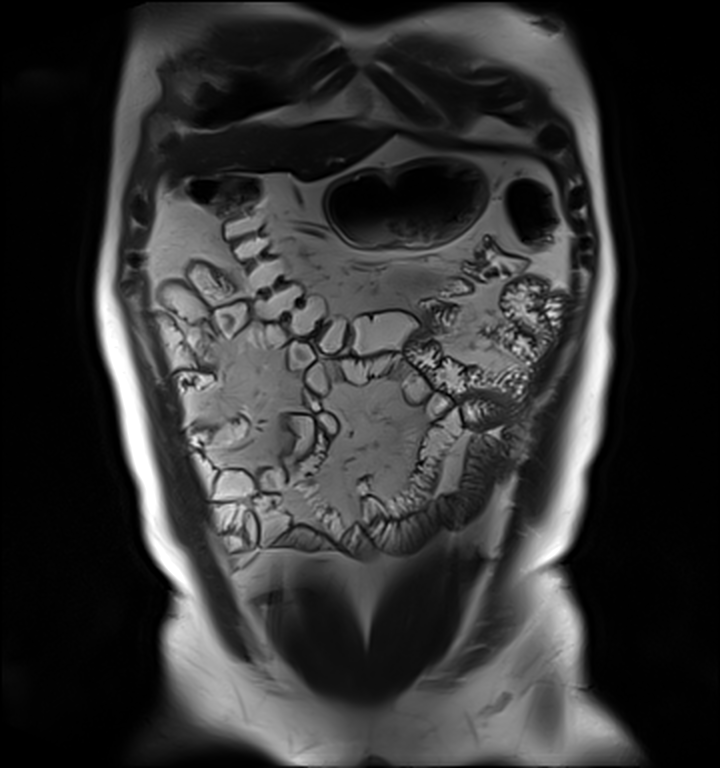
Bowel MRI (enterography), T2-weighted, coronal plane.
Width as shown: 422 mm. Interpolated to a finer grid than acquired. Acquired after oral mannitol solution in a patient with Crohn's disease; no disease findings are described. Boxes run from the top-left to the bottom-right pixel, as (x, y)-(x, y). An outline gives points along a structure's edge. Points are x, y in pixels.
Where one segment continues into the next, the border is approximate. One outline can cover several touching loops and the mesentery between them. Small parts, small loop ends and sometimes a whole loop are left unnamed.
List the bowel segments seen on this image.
Seen on this image: the stomach, the jejunum/ileum on both sides, the transverse colon on both sides and the sigmoid colon on the left side.
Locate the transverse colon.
Outline (224, 172) (245, 172) (263, 182) (269, 233) (287, 258) (291, 275) (306, 292) (319, 294) (328, 312) (355, 318) (360, 312) (409, 310) (419, 324) (415, 337) (403, 349) (380, 351) (377, 355) (342, 353) (337, 359) (330, 359) (319, 347) (290, 335) (288, 328) (277, 321) (260, 319) (250, 305) (244, 270) (220, 237) (220, 218) (190, 201) (184, 189) (194, 176); outline (486, 234) (493, 236) (504, 250) (519, 256) (509, 273) (485, 283) (476, 283) (473, 291) (465, 295) (436, 295) (434, 284) (446, 276) (455, 276) (458, 262) (469, 256); box (502, 176)-(559, 251).
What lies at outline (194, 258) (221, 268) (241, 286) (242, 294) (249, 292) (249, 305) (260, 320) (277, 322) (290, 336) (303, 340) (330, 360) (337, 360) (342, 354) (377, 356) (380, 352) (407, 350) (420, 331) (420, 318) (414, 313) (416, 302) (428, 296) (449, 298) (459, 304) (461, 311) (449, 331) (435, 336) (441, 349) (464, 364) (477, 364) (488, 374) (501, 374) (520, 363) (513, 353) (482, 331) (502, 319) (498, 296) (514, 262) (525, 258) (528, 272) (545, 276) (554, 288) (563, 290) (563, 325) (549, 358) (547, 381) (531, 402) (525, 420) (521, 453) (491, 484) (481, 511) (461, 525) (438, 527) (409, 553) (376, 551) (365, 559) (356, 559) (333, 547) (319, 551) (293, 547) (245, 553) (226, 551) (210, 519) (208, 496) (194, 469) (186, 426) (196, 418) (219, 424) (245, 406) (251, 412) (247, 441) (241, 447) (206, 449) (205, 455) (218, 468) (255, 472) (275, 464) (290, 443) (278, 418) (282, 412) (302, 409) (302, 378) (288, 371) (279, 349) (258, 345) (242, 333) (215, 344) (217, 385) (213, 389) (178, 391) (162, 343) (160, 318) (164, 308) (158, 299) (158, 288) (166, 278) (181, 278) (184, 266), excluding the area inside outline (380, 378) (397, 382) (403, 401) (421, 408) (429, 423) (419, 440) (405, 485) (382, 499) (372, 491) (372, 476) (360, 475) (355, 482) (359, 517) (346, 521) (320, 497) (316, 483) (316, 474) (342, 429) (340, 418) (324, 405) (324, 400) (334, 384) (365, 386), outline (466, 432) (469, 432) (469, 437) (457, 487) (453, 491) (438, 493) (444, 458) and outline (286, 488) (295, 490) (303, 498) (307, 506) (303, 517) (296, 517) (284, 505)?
Jejunum/ileum.
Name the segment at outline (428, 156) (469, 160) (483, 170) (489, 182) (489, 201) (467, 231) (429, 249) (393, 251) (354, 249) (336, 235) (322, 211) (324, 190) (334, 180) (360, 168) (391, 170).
Stomach.
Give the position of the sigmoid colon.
Box (424, 544)-(487, 591).